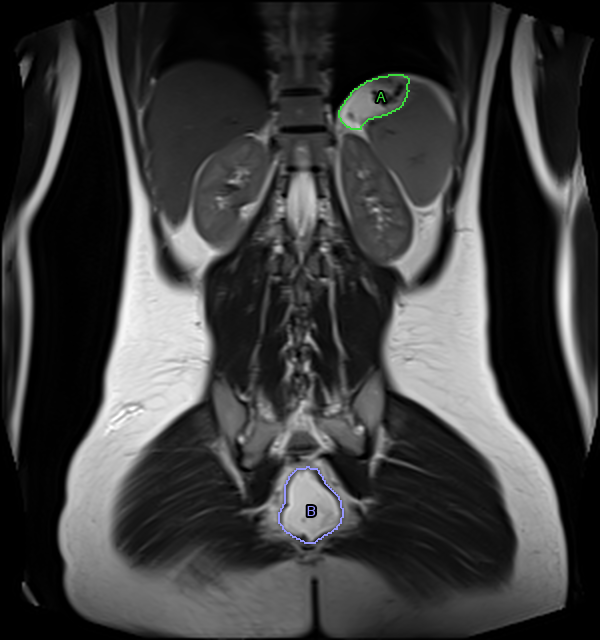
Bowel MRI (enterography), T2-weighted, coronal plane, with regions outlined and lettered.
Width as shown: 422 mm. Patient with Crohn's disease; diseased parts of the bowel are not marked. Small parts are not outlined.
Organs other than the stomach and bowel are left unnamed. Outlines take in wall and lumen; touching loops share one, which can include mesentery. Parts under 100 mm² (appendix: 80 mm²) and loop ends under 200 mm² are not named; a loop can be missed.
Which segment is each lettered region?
A: stomach
B: rectum